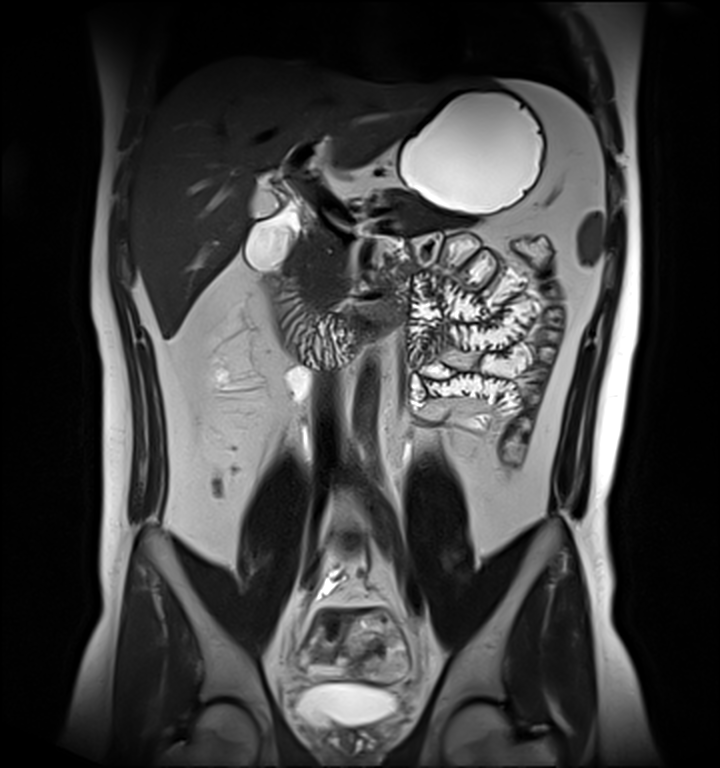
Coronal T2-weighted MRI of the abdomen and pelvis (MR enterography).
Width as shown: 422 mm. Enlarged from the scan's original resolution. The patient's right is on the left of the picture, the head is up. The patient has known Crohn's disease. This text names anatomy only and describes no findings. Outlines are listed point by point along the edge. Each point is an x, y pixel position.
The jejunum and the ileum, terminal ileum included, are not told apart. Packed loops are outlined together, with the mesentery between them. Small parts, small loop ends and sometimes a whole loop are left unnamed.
The slice passes through the stomach on the left side, the duodenum on both sides, the small intestine on both sides, the appendix on the right side, the descending colon on the left side and the sigmoid colon.
Stomach: outline (480, 82) (505, 86) (531, 106) (547, 136) (543, 171) (537, 187) (523, 201) (501, 213) (462, 215) (442, 211) (416, 197) (398, 179) (398, 146) (446, 96).
The duodenum is seen at outline (292, 194) (303, 198) (313, 215) (303, 230) (303, 241) (281, 267) (295, 270) (297, 289) (306, 302) (328, 312) (339, 312) (346, 304) (371, 306) (384, 301) (388, 290) (374, 279) (374, 270) (381, 268) (386, 259) (388, 236) (411, 242) (414, 236) (430, 230) (443, 232) (439, 261) (420, 267) (411, 278) (407, 321) (385, 339) (362, 345) (349, 365) (335, 371) (312, 369) (288, 353) (274, 331) (268, 290) (262, 285) (264, 272) (248, 269) (242, 259) (242, 242) (248, 228) (256, 220) (281, 210).
The small intestine appears in 3 parts: outline (290, 364) (307, 366) (311, 372) (309, 395) (303, 403) (296, 403) (294, 394) (284, 387) (282, 370); outline (334, 564) (339, 564) (343, 568) (347, 579) (343, 583) (336, 585) (333, 591) (325, 597) (322, 597) (319, 601) (314, 601) (314, 594) (318, 591) (318, 586) (328, 575) (330, 568); outline (458, 232) (479, 234) (483, 243) (499, 250) (505, 263) (525, 276) (543, 298) (533, 344) (535, 355) (517, 386) (521, 396) (517, 409) (507, 419) (500, 419) (494, 406) (483, 397) (438, 397) (417, 411) (406, 403) (406, 376) (414, 367) (404, 349) (410, 311) (408, 290) (414, 274) (420, 268) (431, 270) (440, 261) (444, 240), excluding the area inside outline (444, 348) (466, 352) (479, 350) (481, 355) (471, 371) (460, 371) (434, 357).
Appendix: outline (216, 474) (219, 474) (223, 480) (223, 495) (221, 497) (212, 495) (212, 478).
The descending colon occupies outline (524, 234) (547, 234) (557, 250) (555, 277) (567, 296) (567, 325) (529, 451) (519, 469) (508, 469) (498, 461) (496, 444) (502, 426) (514, 417) (522, 399) (522, 376) (534, 363) (536, 334) (544, 323) (542, 310) (548, 303) (534, 287) (534, 272) (508, 247) (510, 238).
The sigmoid colon lies at outline (322, 606) (381, 606) (389, 610) (409, 642) (409, 667) (401, 681) (391, 687) (378, 687) (364, 685) (349, 675) (300, 673) (294, 665) (294, 652) (308, 631) (312, 614).